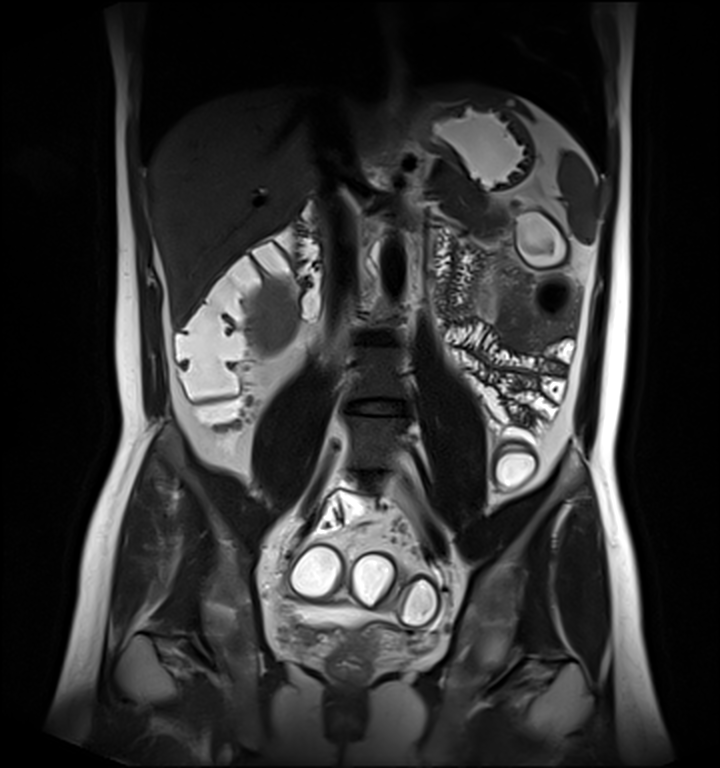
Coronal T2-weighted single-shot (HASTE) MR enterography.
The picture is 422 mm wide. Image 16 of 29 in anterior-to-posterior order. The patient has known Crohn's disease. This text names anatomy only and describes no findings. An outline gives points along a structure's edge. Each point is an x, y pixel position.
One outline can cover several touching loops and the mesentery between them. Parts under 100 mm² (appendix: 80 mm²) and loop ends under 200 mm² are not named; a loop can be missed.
Bowel segments:
- Stomach: outline (464, 102) (505, 108) (529, 130) (535, 163) (519, 185) (505, 191) (482, 191) (466, 177) (454, 154) (430, 137) (430, 118) (444, 108)
- Duodenum: outline (306, 198) (315, 200) (313, 227) (323, 244) (323, 313) (313, 323) (300, 319) (300, 288) (290, 275) (286, 259) (296, 249) (296, 228) (290, 222)
- Jejunum/ileum: outline (340, 484) (349, 484) (365, 500) (367, 509) (353, 525) (333, 533) (318, 533) (316, 520) (322, 502) (326, 494); outline (430, 208) (467, 230) (480, 246) (503, 252) (529, 272) (537, 284) (533, 303) (542, 316) (563, 316) (574, 307) (576, 292) (579, 296) (575, 355) (565, 399) (557, 417) (535, 443) (502, 439) (488, 429) (476, 392) (448, 353) (428, 269) (432, 259), excluding the area inside outline (488, 274) (491, 274) (497, 290) (493, 321) (484, 319) (474, 305) (476, 286)
- Ascending colon: outline (266, 240) (273, 240) (277, 253) (285, 256) (289, 275) (285, 281) (268, 281) (243, 302) (241, 329) (247, 338) (247, 355) (239, 368) (243, 419) (241, 429) (218, 439) (198, 423) (182, 393) (172, 359) (172, 334) (204, 301) (212, 284) (240, 256)
- Transverse colon: outline (284, 222) (295, 228) (295, 249) (289, 255) (278, 253) (274, 241) (280, 224)
- Descending colon: outline (506, 440) (527, 442) (539, 458) (535, 475) (513, 491) (500, 491) (492, 481) (494, 452); outline (520, 202) (541, 206) (559, 222) (571, 246) (567, 265) (538, 271) (520, 259) (514, 249) (514, 212); outline (558, 272) (567, 276) (573, 286) (573, 307) (559, 317) (546, 317) (536, 309) (534, 292) (542, 278)
- Sigmoid colon: outline (314, 542) (335, 546) (348, 566) (364, 552) (381, 550) (395, 558) (404, 574) (427, 574) (439, 588) (439, 615) (433, 623) (416, 629) (404, 627) (391, 609) (368, 611) (355, 603) (322, 605) (298, 599) (288, 585) (288, 568)
- Rectum: outline (354, 640) (363, 644) (373, 673) (361, 687) (348, 689) (338, 685) (326, 673) (324, 660) (334, 650)